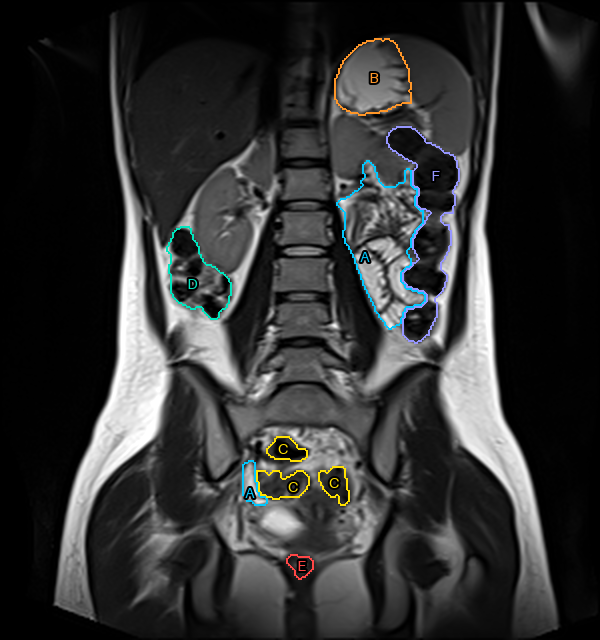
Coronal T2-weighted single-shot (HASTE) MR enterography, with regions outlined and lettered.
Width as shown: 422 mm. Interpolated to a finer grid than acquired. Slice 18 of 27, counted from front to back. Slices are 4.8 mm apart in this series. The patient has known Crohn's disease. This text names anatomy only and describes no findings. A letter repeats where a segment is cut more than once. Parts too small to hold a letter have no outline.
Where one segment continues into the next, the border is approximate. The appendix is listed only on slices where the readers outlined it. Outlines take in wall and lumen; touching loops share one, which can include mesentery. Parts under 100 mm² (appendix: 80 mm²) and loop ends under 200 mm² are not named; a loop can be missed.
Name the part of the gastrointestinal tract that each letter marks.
A: small intestine
B: stomach
C: sigmoid colon
D: ascending colon
E: rectum
F: descending colon